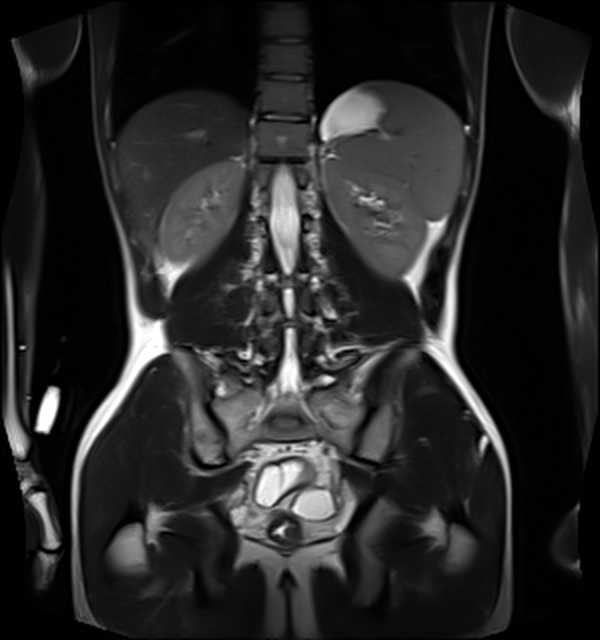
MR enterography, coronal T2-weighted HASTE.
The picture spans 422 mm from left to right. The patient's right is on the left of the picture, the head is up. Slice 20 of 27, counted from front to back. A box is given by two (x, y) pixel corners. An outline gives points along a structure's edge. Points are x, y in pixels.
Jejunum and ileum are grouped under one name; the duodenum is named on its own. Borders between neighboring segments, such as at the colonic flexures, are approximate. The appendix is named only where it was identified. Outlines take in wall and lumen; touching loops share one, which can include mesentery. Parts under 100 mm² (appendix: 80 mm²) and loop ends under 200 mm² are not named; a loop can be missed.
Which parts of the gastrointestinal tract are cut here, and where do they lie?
The slice passes through the stomach to the left of the midline, the sigmoid colon and the rectum.
The stomach occupies box (318, 84)-(387, 143).
Sigmoid colon: box (252, 456)-(339, 521).
The rectum occupies box (266, 512)-(303, 551).